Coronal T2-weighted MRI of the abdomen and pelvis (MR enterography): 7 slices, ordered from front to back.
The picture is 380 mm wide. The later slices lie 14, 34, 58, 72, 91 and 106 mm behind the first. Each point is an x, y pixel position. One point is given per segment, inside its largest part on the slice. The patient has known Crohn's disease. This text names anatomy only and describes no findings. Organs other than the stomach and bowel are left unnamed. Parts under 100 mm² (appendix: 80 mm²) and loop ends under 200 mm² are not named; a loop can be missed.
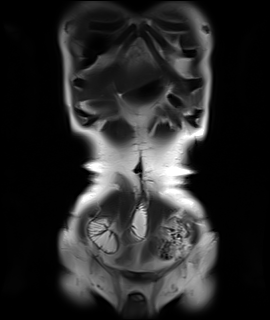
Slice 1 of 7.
Stomach (147, 92), small intestine (101, 237), transverse colon (175, 101), sigmoid colon (176, 230).
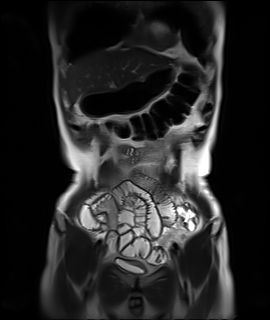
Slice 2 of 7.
Stomach (136, 96), small intestine (172, 211), transverse colon (172, 110), sigmoid colon (188, 219).
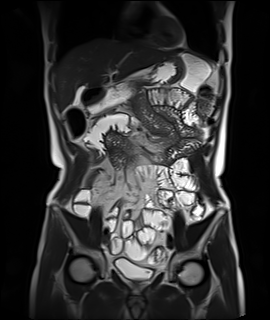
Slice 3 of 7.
Stomach (97, 100), small intestine (188, 186), ascending colon (75, 120), transverse colon (122, 123), descending colon (207, 100), sigmoid colon (159, 254).
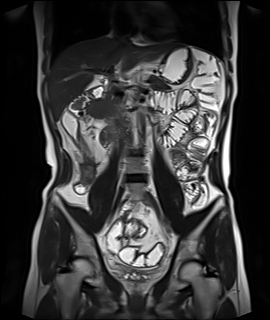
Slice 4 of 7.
Stomach (175, 67), duodenum (78, 107), small intestine (203, 144), cecum (87, 177), ascending colon (70, 123), transverse colon (200, 56), descending colon (204, 84), sigmoid colon (129, 254).
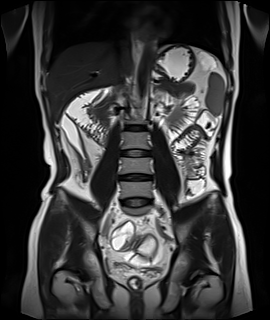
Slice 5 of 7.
Stomach (177, 63), duodenum (79, 110), small intestine (172, 136), cecum (86, 172), ascending colon (72, 133), descending colon (195, 182), sigmoid colon (140, 251), rectum (135, 283).
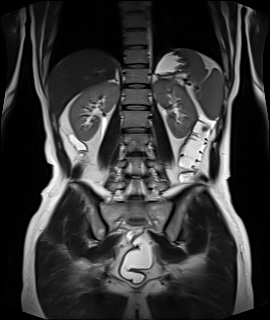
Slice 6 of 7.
Stomach (171, 63), ascending colon (80, 146), descending colon (190, 154), sigmoid colon (135, 239), rectum (138, 259).
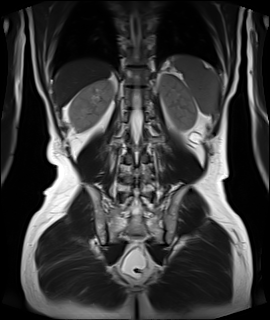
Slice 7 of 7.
Descending colon (195, 138), rectum (136, 260).
Course from stomach to rectum: stomach on slices 1, 2, 3, 4, 5 and 6; duodenum on slices 4 and 5; small intestine on slices 1, 2, 3, 4 and 5; cecum on slices 4 and 5; ascending colon on slices 3, 4, 5 and 6; transverse colon on slices 1, 2, 3 and 4; descending colon on slices 3, 4, 5, 6 and 7; sigmoid colon on slices 1, 2, 3, 4, 5 and 6; rectum on slices 5, 6 and 7.